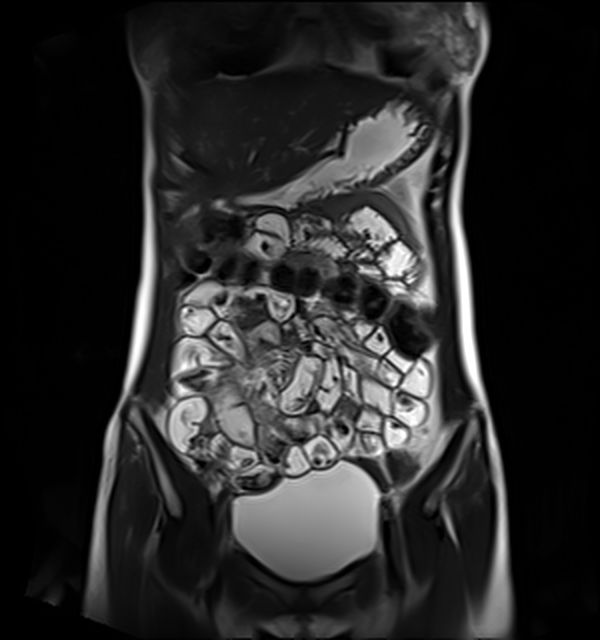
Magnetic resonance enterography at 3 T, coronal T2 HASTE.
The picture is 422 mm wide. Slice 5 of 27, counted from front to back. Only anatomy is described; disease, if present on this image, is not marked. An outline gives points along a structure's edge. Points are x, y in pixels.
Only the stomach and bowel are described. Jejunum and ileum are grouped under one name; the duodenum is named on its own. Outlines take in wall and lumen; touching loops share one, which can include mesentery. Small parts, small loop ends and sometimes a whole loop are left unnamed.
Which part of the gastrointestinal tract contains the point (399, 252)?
Small intestine.
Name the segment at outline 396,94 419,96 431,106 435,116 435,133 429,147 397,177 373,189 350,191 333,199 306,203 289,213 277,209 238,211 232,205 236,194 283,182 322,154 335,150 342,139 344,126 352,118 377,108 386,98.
Stomach.
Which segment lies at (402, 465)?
Sigmoid colon.
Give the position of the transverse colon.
Outline 206,202 211,202 216,210 239,214 243,218 243,237 237,249 264,262 275,262 285,254 286,258 305,260 318,274 337,276 349,272 358,280 383,286 394,300 409,300 414,310 419,310 424,304 433,304 437,310 437,335 433,338 431,351 427,355 402,357 388,341 386,328 373,319 362,317 355,303 294,295 267,279 260,279 253,285 218,281 212,273 212,246 202,229 202,206.
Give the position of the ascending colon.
Outline 190,206 203,212 201,229 209,244 213,265 207,273 196,275 193,285 174,287 172,268 180,263 178,224 182,214.
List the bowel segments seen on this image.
Seen on this image: the stomach on both sides, the small intestine on both sides, the ascending colon on the right side, the transverse colon on both sides and the sigmoid colon on the left side.